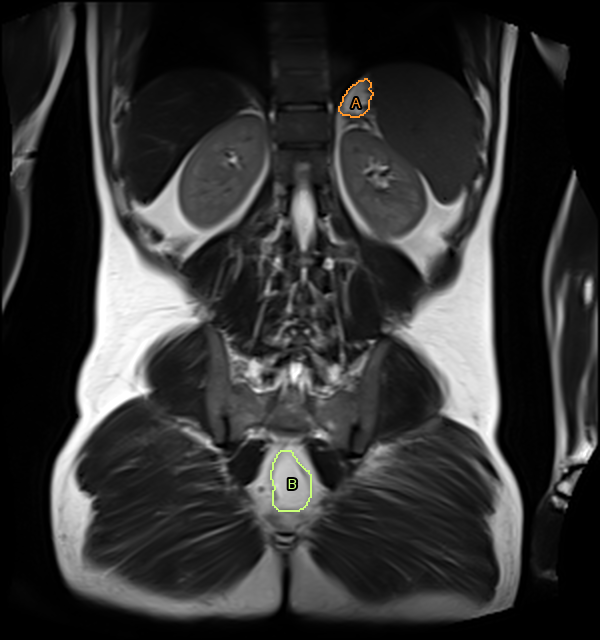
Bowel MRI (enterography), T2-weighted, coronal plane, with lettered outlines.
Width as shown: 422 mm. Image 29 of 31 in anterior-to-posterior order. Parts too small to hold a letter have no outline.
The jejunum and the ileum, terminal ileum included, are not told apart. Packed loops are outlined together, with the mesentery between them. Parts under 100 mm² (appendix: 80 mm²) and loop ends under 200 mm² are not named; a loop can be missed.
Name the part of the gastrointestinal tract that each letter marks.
A: stomach
B: rectum